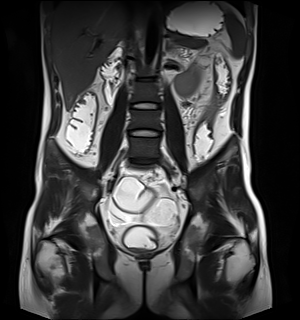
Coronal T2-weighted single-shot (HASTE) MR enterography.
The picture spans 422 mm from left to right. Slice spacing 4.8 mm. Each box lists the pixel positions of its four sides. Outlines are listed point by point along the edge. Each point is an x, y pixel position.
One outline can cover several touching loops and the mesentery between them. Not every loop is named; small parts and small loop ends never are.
Seen on this image: the stomach on the left side, the duodenum on the right side, the small intestine (jejunum and ileum) on both sides, the ascending colon on the right side, the descending colon on the left side, the sigmoid colon on both sides and the rectum.
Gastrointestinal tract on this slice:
- Stomach: box left=165, top=1, right=224, bottom=37
- Duodenum: box left=99, top=46, right=123, bottom=107
- Small intestine (jejunum and ileum): outline (108, 196) (111, 197) (112, 202) (119, 210) (128, 214) (139, 215) (140, 219) (132, 220) (128, 223) (124, 223) (119, 226) (112, 226) (108, 217); box left=177, top=47, right=193, bottom=58; box left=182, top=101, right=194, bottom=119
- Ascending colon: box left=64, top=92, right=98, bottom=156
- Descending colon: outline (218, 52) (222, 53) (231, 69) (231, 89) (226, 101) (219, 107) (214, 118) (212, 127) (212, 137) (214, 140) (213, 145) (207, 155) (197, 161) (193, 153) (192, 136) (197, 122) (211, 104) (213, 94) (213, 61) (215, 54)
- Sigmoid colon: outline (125, 175) (135, 177) (144, 185) (143, 193) (138, 195) (138, 197) (129, 208) (129, 212) (132, 213) (124, 211) (116, 206) (112, 198) (112, 191) (115, 189) (117, 181) (121, 176); box left=144, top=197, right=178, bottom=228
- Rectum: box left=121, top=225, right=158, bottom=251; outline (144, 186) (153, 189) (156, 193) (156, 197) (152, 200) (152, 202) (147, 209) (144, 210) (141, 214) (130, 212) (130, 208) (136, 201) (137, 198) (139, 197) (139, 195) (144, 193)